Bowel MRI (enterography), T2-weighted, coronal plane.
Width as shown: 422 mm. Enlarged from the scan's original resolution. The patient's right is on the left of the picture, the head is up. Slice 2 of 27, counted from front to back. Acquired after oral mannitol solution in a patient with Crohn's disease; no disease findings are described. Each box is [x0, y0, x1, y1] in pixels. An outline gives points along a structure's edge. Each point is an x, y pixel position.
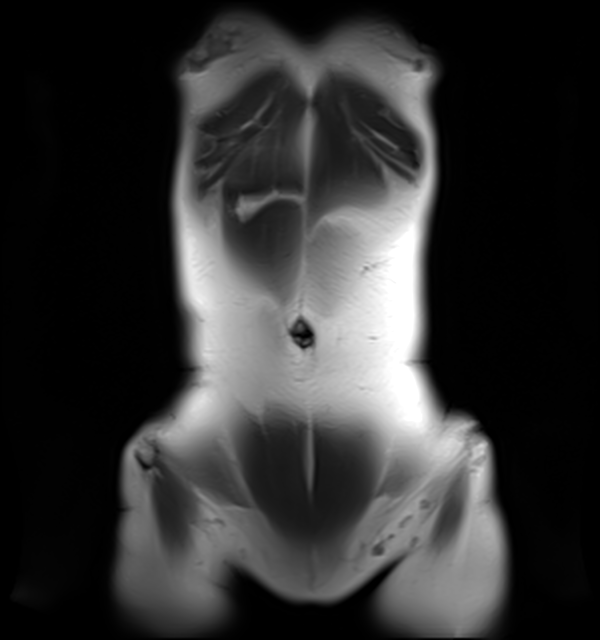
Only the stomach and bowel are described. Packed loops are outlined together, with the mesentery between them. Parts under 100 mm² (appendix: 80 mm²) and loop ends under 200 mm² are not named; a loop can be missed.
This image shows no part of the stomach, small intestine, colon or rectum.